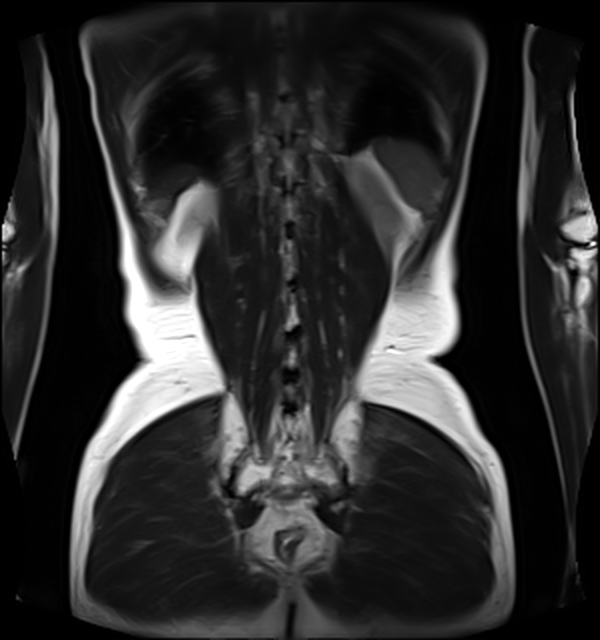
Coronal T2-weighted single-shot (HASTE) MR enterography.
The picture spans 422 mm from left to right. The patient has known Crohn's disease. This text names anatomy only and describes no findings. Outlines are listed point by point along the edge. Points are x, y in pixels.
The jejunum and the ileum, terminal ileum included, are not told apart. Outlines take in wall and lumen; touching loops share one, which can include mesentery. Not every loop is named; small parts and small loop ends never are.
The slice passes through the rectum.
Stomach and bowel:
- Rectum: outline 286,526 305,528 305,539 299,544 295,559 289,565 282,563 274,555 272,547 274,532